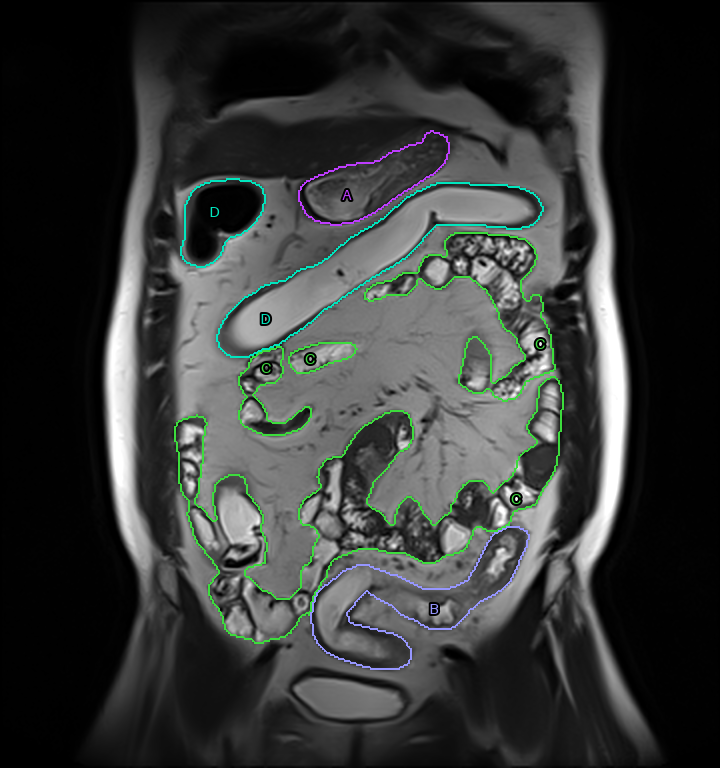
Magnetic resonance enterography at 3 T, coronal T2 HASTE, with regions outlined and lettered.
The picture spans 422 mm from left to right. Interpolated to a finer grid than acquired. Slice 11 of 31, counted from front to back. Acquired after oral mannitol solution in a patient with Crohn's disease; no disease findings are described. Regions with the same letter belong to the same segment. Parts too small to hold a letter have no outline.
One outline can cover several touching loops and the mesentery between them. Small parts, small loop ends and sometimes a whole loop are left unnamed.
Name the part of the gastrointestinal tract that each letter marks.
A: stomach
B: sigmoid colon
C: jejunum/ileum
D: transverse colon